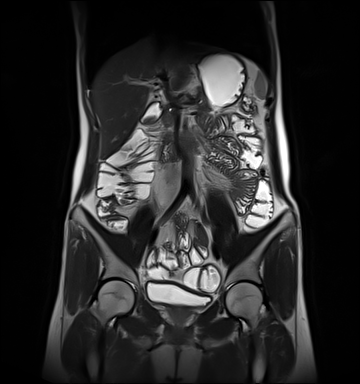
Coronal T2-weighted MRI of the abdomen and pelvis (MR enterography).
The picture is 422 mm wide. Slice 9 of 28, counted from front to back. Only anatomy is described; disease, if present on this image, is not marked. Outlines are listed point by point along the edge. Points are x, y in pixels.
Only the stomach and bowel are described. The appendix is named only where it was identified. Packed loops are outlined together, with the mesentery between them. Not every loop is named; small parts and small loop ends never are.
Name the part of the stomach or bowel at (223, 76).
Stomach.
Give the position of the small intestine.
Outline 97,205 100,206 101,210 117,210 121,215 127,217 129,221 126,232 120,233 110,227 106,221 108,217 100,219 98,216; outline 177,212 182,212 188,217 186,230 192,239 197,237 195,235 195,224 190,219 199,220 203,224 208,238 206,246 208,256 199,265 191,266 185,270 181,268 171,270 166,279 151,279 146,273 146,256 152,247 159,247 167,240 172,242 176,240 173,217; outline 220,114 227,114 228,130 241,146 239,156 241,166 256,170 264,168 268,171 269,183 265,181 259,183 254,193 253,201 248,207 248,211 243,215 237,214 228,195 231,182 204,160 207,129 210,122 208,116.
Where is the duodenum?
Outline 152,101 161,102 163,107 162,113 158,119 142,123 139,119 148,104; outline 168,143 170,143 173,148 174,158 171,161 161,163 158,159 159,151; outline 200,116 207,116 209,118 207,128 201,126 196,121 196,118.
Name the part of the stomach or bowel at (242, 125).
Transverse colon.
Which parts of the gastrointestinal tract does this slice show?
Seen on this image: the stomach on the patient's left, the duodenum on both sides of the midline, the small intestine on both sides of the midline, the cecum on the patient's right, the ascending colon on the patient's right, the transverse colon on both sides of the midline, the descending colon on the patient's left and the sigmoid colon.